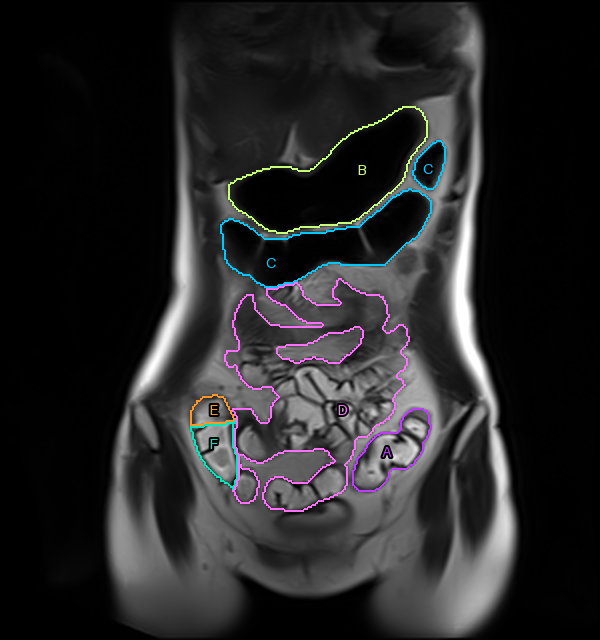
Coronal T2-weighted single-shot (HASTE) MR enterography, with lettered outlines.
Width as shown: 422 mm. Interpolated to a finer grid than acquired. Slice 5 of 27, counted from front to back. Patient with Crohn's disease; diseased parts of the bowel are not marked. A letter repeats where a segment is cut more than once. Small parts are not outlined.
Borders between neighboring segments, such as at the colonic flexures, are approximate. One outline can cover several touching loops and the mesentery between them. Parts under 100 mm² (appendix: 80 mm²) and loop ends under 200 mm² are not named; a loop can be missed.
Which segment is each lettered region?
A: sigmoid colon
B: stomach
C: transverse colon
D: small intestine
E: ascending colon
F: cecum